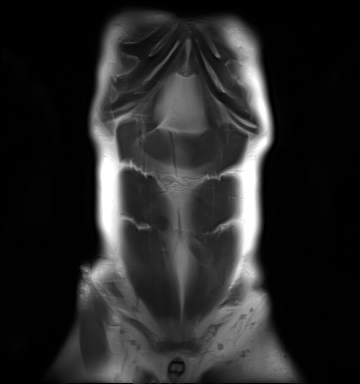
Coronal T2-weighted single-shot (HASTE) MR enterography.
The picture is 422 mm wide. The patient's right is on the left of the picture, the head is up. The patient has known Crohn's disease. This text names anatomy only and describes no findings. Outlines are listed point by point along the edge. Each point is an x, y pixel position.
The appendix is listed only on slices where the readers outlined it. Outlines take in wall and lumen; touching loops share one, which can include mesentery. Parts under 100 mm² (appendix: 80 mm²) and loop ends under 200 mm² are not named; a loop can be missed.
None of the segments from stomach to rectum is seen here.